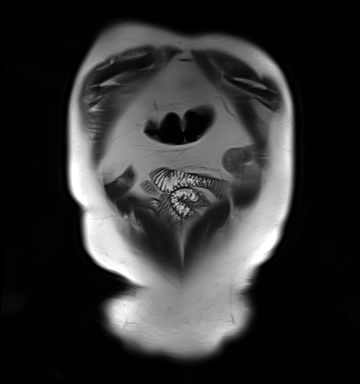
Coronal T2-weighted MRI of the abdomen and pelvis (MR enterography): 7 slices, ordered from front to back.
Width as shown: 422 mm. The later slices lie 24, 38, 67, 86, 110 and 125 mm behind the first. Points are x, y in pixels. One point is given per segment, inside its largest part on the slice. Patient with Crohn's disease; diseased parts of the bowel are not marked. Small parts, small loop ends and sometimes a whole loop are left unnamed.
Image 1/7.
Small bowel (179, 193), transverse colon (188, 127).
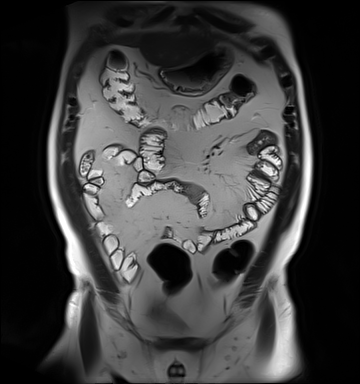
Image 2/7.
Stomach (196, 77), small bowel (270, 172), transverse colon (117, 90), sigmoid colon (171, 263).
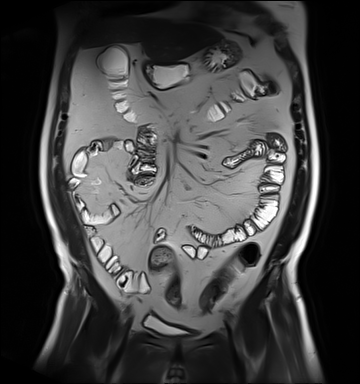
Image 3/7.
Stomach (163, 77), small bowel (269, 208), transverse colon (114, 62), sigmoid colon (249, 255).
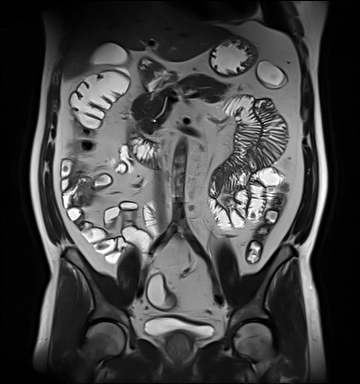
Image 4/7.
Stomach (235, 55), duodenum (146, 152), small bowel (277, 178), cecum (80, 195), ascending colon (96, 93), descending colon (272, 77), sigmoid colon (158, 296).
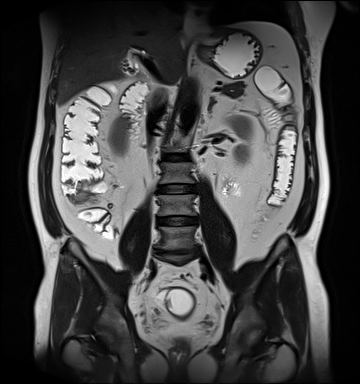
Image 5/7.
Stomach (238, 53), duodenum (130, 104), small bowel (98, 228), appendix (115, 229), cecum (75, 197), ascending colon (81, 162), descending colon (276, 90), sigmoid colon (180, 302), rectum (177, 355).
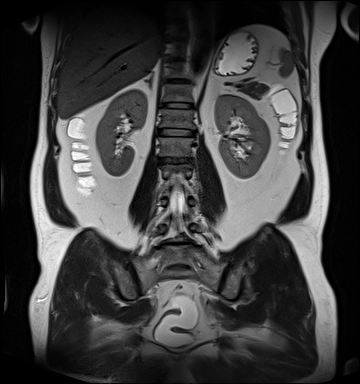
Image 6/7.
Stomach (238, 56), ascending colon (80, 153), descending colon (283, 102), sigmoid colon (179, 299), rectum (171, 331).
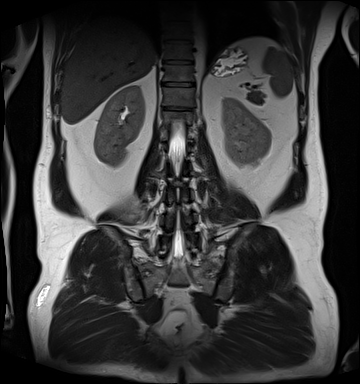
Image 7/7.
Stomach (231, 61), rectum (171, 326).
In order along the tract: stomach on images 2, 3, 4, 5, 6 and 7; duodenum on images 4 and 5; small bowel on images 1, 2, 3, 4 and 5; appendix on image 5; cecum on images 4 and 5; ascending colon on images 4, 5 and 6; transverse colon on images 1, 2 and 3; descending colon on images 4, 5 and 6; sigmoid colon on images 2, 3, 4, 5 and 6; rectum on images 5, 6 and 7.